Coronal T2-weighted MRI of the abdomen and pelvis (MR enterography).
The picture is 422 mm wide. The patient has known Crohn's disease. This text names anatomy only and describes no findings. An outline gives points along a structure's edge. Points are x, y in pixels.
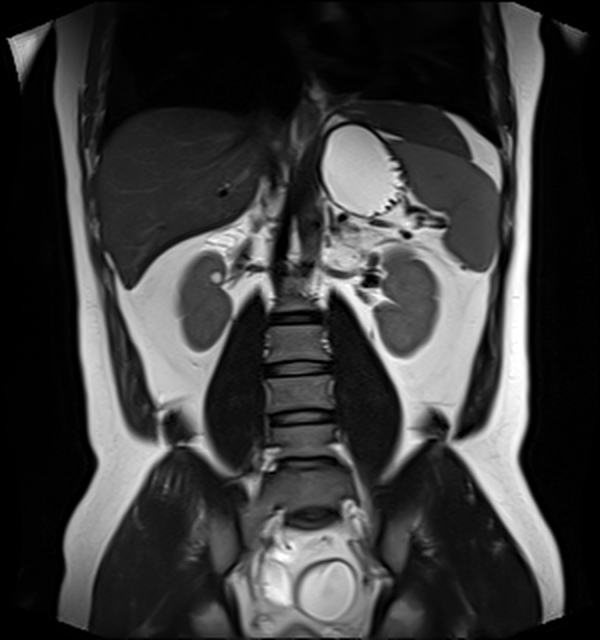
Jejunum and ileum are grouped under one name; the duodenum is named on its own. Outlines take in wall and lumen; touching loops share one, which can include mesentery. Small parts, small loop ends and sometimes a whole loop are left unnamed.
The stomach occupies outline (346, 120) (357, 120) (371, 126) (401, 160) (405, 170) (405, 195) (401, 201) (387, 213) (371, 219) (350, 215) (336, 207) (326, 197) (318, 179) (322, 136) (330, 126).
The duodenum is seen at outline (236, 224) (241, 224) (245, 231) (229, 253) (222, 255) (213, 249) (200, 247) (206, 243) (212, 232).
The small intestine (jejunum and ileum) lies in 2 separate regions: outline (276, 566) (281, 566) (289, 576) (293, 603) (287, 607) (268, 601) (262, 589) (266, 570); outline (290, 540) (297, 547) (293, 551) (290, 551) (289, 549) (281, 550) (282, 552) (287, 552) (293, 556) (293, 559) (289, 563) (278, 563) (273, 557) (266, 557) (264, 555) (270, 550) (279, 550) (280, 548) (278, 546) (280, 544) (287, 544).
The rectum lies in 2 separate regions: outline (292, 622) (305, 622) (319, 634) (321, 639) (276, 639) (274, 637); outline (318, 558) (347, 560) (357, 576) (355, 603) (335, 623) (318, 623) (306, 617) (294, 599) (294, 584) (298, 576).